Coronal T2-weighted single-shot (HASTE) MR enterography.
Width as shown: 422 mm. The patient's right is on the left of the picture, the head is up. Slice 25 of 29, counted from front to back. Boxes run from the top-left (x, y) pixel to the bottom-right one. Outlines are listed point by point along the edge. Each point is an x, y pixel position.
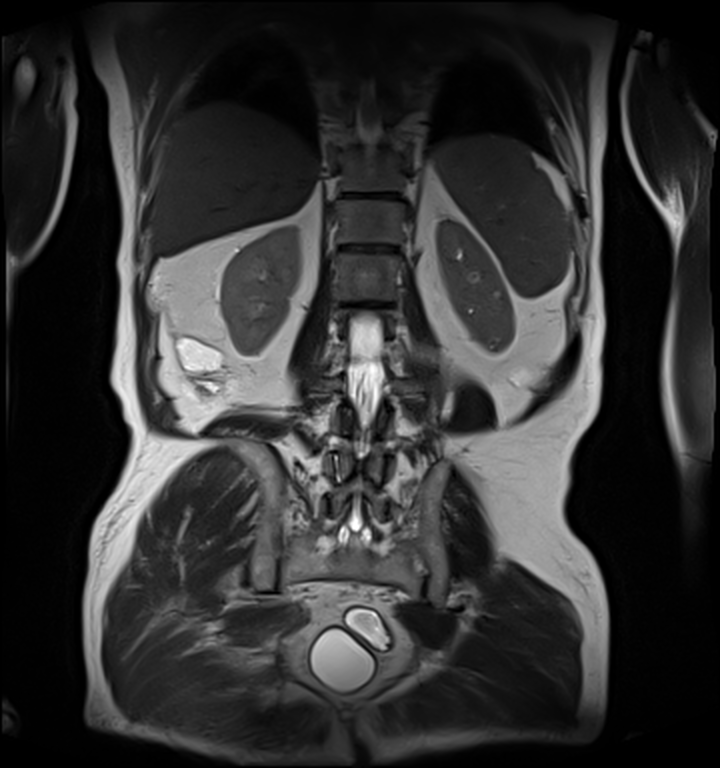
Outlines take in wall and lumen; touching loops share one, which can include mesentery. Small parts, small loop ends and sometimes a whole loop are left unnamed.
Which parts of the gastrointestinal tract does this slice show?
Seen on this image: the cecum on the right side, the ascending colon on the right side, the sigmoid colon and the rectum.
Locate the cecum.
Box (178, 350) to (227, 393).
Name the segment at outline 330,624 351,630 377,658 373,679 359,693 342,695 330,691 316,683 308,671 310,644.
Rectum.
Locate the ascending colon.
Outline 180,336 193,336 204,344 215,346 215,349 219,350 221,355 212,357 207,353 198,353 197,351 188,351 187,349 180,349 176,353 174,344 176,343 176,338.